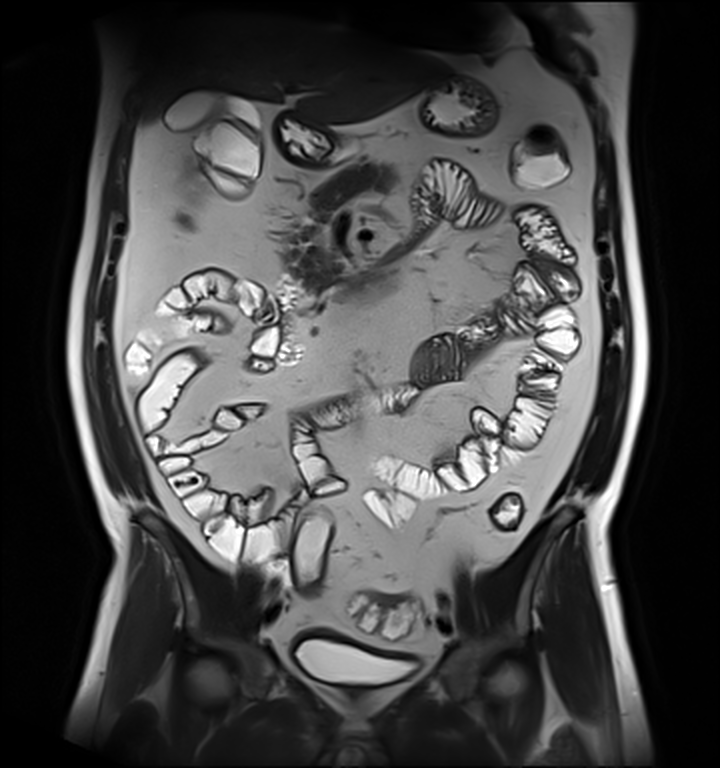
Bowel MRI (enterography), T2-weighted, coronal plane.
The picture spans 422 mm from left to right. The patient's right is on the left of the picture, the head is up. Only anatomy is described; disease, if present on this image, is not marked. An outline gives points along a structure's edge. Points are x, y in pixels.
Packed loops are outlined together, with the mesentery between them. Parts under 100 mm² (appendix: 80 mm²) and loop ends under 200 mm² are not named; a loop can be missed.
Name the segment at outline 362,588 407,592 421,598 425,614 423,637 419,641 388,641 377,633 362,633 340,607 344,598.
Sigmoid colon.
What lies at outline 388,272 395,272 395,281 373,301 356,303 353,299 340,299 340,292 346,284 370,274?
Duodenum.
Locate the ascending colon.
Outline 188,156 195,158 194,170 198,169 200,158 207,158 234,174 251,178 253,193 245,201 226,201 216,191 207,203 194,207 191,199 182,199 184,192 180,189 180,178 186,175 184,162.
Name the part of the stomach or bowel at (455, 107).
Stomach.
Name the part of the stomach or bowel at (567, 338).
Jejunum/ileum.
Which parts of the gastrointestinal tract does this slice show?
Seen on this image: the stomach on both sides, the duodenum, the jejunum/ileum on both sides, the ascending colon on the right side, the transverse colon on both sides, the descending colon on the left side and the sigmoid colon on both sides.